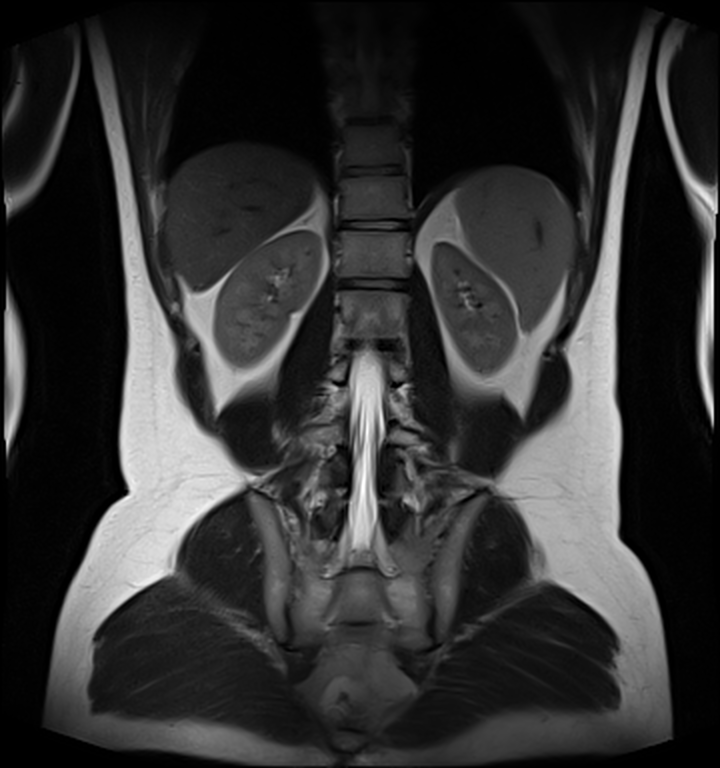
Magnetic resonance enterography at 3 T, coronal T2 HASTE.
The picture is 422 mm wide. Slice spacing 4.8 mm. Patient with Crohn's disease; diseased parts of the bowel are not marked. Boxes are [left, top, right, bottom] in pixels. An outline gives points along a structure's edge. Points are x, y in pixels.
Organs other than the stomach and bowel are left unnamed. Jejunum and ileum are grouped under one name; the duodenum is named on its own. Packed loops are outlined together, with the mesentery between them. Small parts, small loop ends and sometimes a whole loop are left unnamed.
This slice shows the rectum.
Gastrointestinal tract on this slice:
- Rectum: box [322, 676, 361, 711]